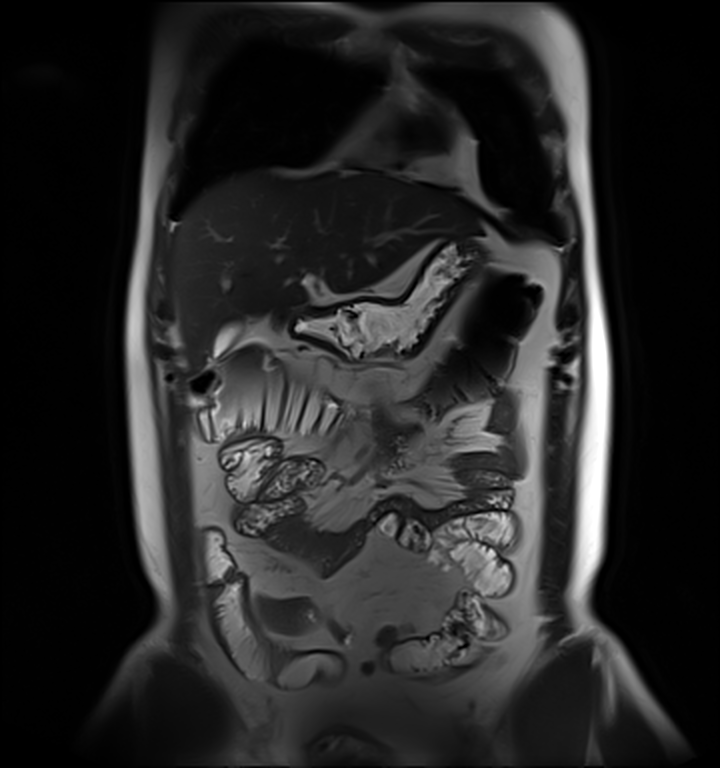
Magnetic resonance enterography at 3 T, coronal T2 HASTE.
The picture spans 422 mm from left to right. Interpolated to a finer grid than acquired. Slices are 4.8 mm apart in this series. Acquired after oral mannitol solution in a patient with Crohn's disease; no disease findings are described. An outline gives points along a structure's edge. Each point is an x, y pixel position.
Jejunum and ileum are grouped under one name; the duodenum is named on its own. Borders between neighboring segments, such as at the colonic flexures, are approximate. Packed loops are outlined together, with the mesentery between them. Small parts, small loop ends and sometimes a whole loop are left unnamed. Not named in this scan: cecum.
Seen on this image: the stomach on both sides, the jejunum/ileum on both sides, the ascending colon on the right side, the transverse colon on both sides and the sigmoid colon on the left side.
{"stomach": "outline 456,236 483,244 489,261 475,279 461,288 415,357 350,363 331,351 288,335 288,318 308,304 333,304 356,296 399,296 426,254 440,242", "jejunum/ileum": "outline 204,526 219,526 225,532 227,549 239,569 249,576 252,596 305,596 317,606 323,619 307,633 282,635 267,629 263,633 292,650 327,648 341,652 347,660 347,671 339,683 312,683 303,689 286,691 271,683 248,681 230,663 208,619 208,594 202,581 198,539; outline 502,390 513,392 519,400 519,423 529,458 525,477 515,482 513,511 521,520 521,541 507,556 515,566 515,587 509,595 489,600 489,607 509,622 501,626 511,628 505,641 470,643 431,675 392,673 380,665 376,632 382,626 395,626 404,636 435,632 456,594 468,587 457,567 442,573 419,553 402,549 395,541 372,531 361,551 324,579 307,561 276,551 263,539 242,537 232,529 234,500 224,487 224,474 216,461 222,444 246,436 275,436 283,440 286,456 309,454 323,460 333,477 325,485 303,492 305,517 316,528 345,530 386,494 407,494 424,508 441,508 461,498 464,494 446,467 446,460 456,452 493,450 500,443 495,435 484,433 482,426 492,400; outline 408,424 419,424 421,431 405,448 407,467 395,474 391,485 380,489 376,487 374,477 378,440", "ascending colon": "outline 216,364 223,372 223,391 215,410 214,445 202,441 196,431 196,408 188,397 188,382 204,368", "transverse colon": "outline 250,342 267,346 292,376 327,390 369,418 373,437 360,439 344,433 337,439 322,441 250,433 218,445 216,410 224,391 224,372 218,362; outline 490,268 525,272 545,290 545,299 517,346 515,367 507,383 493,399 456,409 439,423 398,423 390,419 390,406 413,398 446,350 458,341 460,314", "sigmoid colon": "outline 482,650 499,651 492,651 491,657 480,661 475,666 475,669 465,677 460,677 447,683 440,683 437,687 422,687 431,682 432,678 439,676 444,670 467,662 468,658 474,655 474,652 481,652"}